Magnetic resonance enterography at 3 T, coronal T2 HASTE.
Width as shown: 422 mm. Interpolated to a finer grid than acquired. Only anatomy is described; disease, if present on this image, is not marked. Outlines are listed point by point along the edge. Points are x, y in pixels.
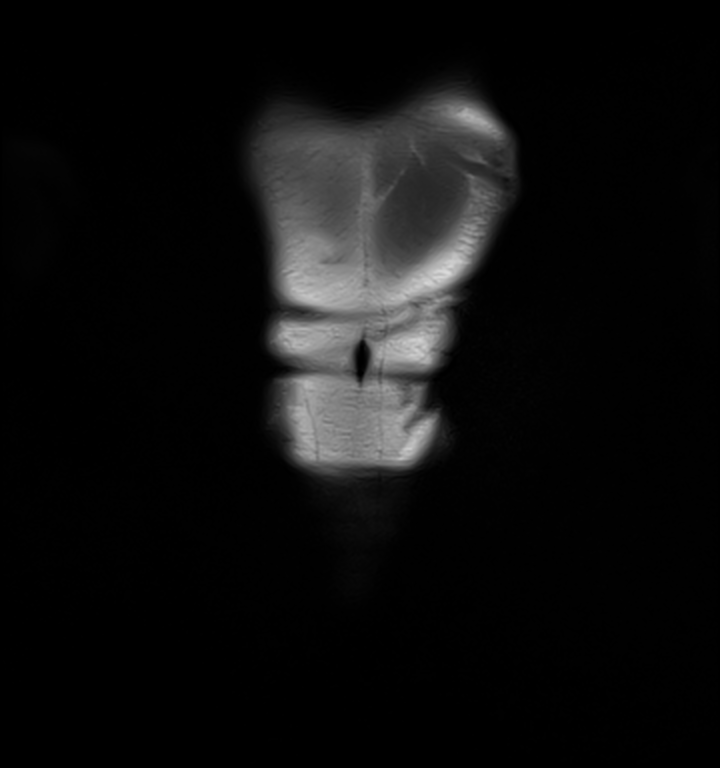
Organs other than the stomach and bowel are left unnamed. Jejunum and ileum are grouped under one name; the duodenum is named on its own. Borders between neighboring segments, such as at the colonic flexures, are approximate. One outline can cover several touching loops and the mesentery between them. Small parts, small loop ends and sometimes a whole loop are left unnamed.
This image shows no part of the stomach, small intestine, colon or rectum.